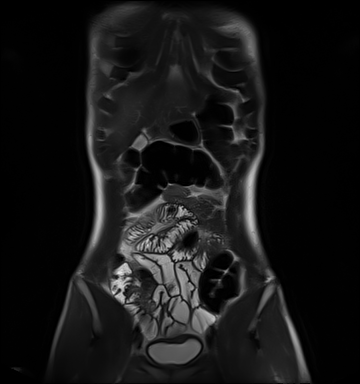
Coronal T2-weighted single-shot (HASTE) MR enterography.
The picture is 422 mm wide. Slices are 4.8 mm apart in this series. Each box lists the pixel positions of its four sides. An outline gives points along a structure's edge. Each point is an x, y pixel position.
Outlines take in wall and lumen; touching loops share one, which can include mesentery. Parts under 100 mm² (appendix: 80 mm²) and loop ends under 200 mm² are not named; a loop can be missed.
This slice shows the stomach, the jejunum/ileum on both sides of the midline, the cecum to the right of the midline, the transverse colon on both sides of the midline and the sigmoid colon.
Stomach: box left=149, top=119, right=200, bottom=145.
The jejunum/ileum occupies outline (170, 186) (188, 190) (188, 195) (193, 198) (198, 198) (201, 195) (210, 195) (220, 203) (215, 204) (213, 208) (222, 211) (222, 230) (218, 234) (221, 244) (208, 242) (207, 240) (212, 236) (213, 232) (198, 225) (188, 231) (181, 242) (184, 247) (191, 248) (199, 239) (209, 253) (209, 262) (202, 273) (197, 292) (202, 305) (208, 312) (215, 315) (216, 319) (214, 323) (202, 332) (195, 331) (188, 324) (185, 333) (177, 338) (168, 339) (158, 336) (149, 340) (141, 334) (132, 316) (123, 306) (126, 303) (126, 291) (131, 281) (132, 273) (129, 268) (133, 270) (139, 267) (132, 256) (134, 244) (128, 243) (124, 234) (130, 225) (129, 221) (137, 220) (148, 214) (155, 214) (157, 207) (166, 201) (164, 193), excluding the area inside outline (155, 219) (161, 222) (173, 219) (175, 222) (171, 226) (160, 229) (156, 232) (151, 232) (151, 229) (155, 224).
Cecum: box left=108, top=262, right=131, bottom=305.
The transverse colon lies in 2 separate regions: outline (156, 141) (205, 152) (217, 166) (222, 184) (217, 188) (211, 189) (193, 184) (180, 185) (169, 183) (149, 204) (136, 211) (131, 210) (126, 195) (135, 185) (136, 174) (130, 181) (127, 181) (122, 170) (122, 155) (129, 148) (134, 148) (140, 152) (147, 145); box left=197, top=102, right=233, bottom=165.
Sigmoid colon, 2 separate parts: outline (193, 230) (197, 231) (197, 241) (193, 246) (186, 247) (182, 242) (183, 238) (188, 232); box left=198, top=244, right=240, bottom=314.